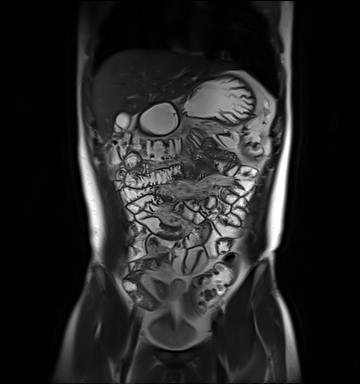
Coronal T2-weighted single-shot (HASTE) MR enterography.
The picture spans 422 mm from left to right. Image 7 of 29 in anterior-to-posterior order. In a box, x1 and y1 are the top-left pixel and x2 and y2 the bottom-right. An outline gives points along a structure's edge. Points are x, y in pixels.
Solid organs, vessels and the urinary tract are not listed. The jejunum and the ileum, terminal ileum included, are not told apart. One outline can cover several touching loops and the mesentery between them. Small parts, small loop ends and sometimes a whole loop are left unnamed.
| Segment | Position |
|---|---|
| stomach | box x1=136 y1=101 x2=180 y2=136; box x1=180 y1=73 x2=255 y2=127 |
| small bowel | outline 192,128 199,128 207,135 208,139 212,140 220,147 233,152 242,165 257,169 259,171 259,180 248,203 249,211 242,225 242,234 234,239 228,251 221,253 214,258 210,258 202,271 198,273 183,274 176,272 168,263 164,262 155,270 146,269 143,272 139,278 140,283 159,302 155,309 147,310 138,305 122,286 121,273 128,261 127,247 130,238 127,234 128,222 124,206 113,184 113,172 130,152 137,153 150,165 152,165 154,169 179,163 186,157 182,155 182,150, excluding the area inside outline 214,173 231,177 233,182 230,185 215,185 211,193 201,199 194,197 182,199 172,193 161,191 160,187 162,185 182,180 195,182, outline 163,204 170,205 170,210 173,213 191,222 195,226 186,235 181,237 181,227 179,225 166,224 158,216 153,214 160,209, outline 160,246 166,248 167,250 159,254 157,254 158,248 and outline 147,255 156,255 155,256 150,256 149,257 145,257; outline 177,278 184,282 184,288 181,290 171,290 164,298 159,297 155,286 155,281 158,280 169,285 |
| transverse colon | outline 124,131 130,131 147,139 168,138 172,136 181,137 181,154 173,160 157,161 145,159 137,152 130,151 118,164 111,164 106,147 111,141 114,132; outline 227,128 239,132 237,147 233,149 221,146 212,139 210,139 209,135 223,132 |
| descending colon | box x1=238 y1=110 x2=270 y2=159 |
| sigmoid colon | outline 229,252 235,252 238,255 238,272 235,281 227,288 226,292 213,308 204,312 199,317 191,317 182,307 183,295 189,291 191,280 211,269 215,263 221,261 |